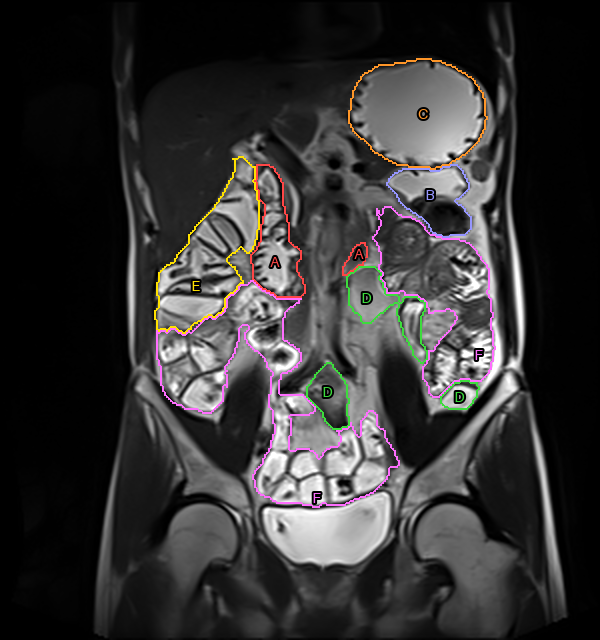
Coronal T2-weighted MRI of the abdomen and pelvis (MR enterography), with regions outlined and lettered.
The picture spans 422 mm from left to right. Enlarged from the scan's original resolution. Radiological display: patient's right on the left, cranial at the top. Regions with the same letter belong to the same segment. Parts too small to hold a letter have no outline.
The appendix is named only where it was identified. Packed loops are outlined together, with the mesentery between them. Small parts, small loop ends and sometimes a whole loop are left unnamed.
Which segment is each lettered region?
A: duodenum
B: descending colon
C: stomach
D: sigmoid colon
E: ascending colon
F: small intestine (jejunum and ileum)